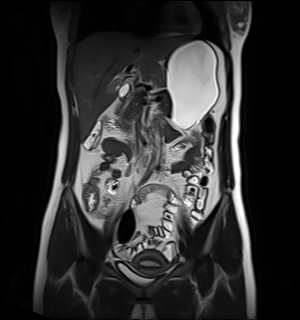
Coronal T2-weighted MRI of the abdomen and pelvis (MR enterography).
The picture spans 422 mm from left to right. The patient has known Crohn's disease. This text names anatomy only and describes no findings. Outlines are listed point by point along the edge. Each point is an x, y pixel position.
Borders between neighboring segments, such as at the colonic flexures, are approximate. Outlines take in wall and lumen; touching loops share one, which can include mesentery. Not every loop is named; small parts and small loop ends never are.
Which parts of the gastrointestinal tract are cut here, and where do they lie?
Stomach: outline (193, 39) (202, 39) (206, 41) (216, 52) (218, 59) (217, 80) (219, 86) (219, 96) (210, 110) (197, 123) (188, 129) (181, 130) (174, 126) (169, 120) (171, 100) (166, 87) (165, 63) (168, 55) (174, 48).
Duodenum, 2 separate parts: outline (126, 82) (130, 84) (131, 90) (128, 96) (122, 99) (118, 96) (117, 90) (123, 83); outline (156, 114) (161, 114) (164, 120) (154, 127) (152, 131) (154, 135) (152, 139) (150, 140) (148, 138) (147, 133) (153, 117).
The jejunum/ileum lies in 5 separate regions: outline (107, 137) (113, 137) (127, 144) (131, 150) (131, 157) (128, 160) (124, 154) (122, 154) (116, 158) (115, 162) (110, 165) (111, 168) (121, 171) (121, 175) (117, 179) (119, 183) (118, 188) (114, 195) (108, 193) (104, 184) (105, 180) (111, 175) (111, 172) (98, 169) (100, 163) (103, 161) (102, 155) (104, 153) (101, 143); outline (109, 119) (114, 119) (119, 121) (121, 123) (121, 126) (117, 129) (107, 128) (105, 126); outline (194, 131) (200, 135) (200, 150) (204, 154) (202, 162) (205, 165) (205, 172) (202, 171) (199, 176) (199, 187) (193, 204) (190, 206) (186, 206) (184, 204) (179, 206) (178, 211) (173, 219) (171, 234) (169, 237) (165, 238) (162, 242) (157, 244) (158, 248) (145, 249) (138, 253) (130, 261) (117, 257) (112, 251) (112, 247) (117, 241) (129, 247) (134, 247) (136, 244) (143, 240) (144, 236) (148, 238) (151, 236) (148, 232) (148, 226) (161, 225) (161, 218) (164, 210) (163, 206) (167, 201) (166, 196) (168, 188) (172, 190) (178, 198) (182, 198) (185, 190) (186, 179) (180, 172) (171, 173) (169, 170) (173, 163) (181, 161) (184, 158) (186, 150) (176, 150) (172, 147) (184, 138) (191, 139) (192, 133); outline (148, 184) (154, 185) (154, 189) (145, 195) (141, 203) (133, 208) (130, 208) (129, 205) (132, 197) (137, 194) (142, 187); outline (165, 121) (180, 133) (178, 137) (168, 143) (164, 141) (164, 138) (161, 132) (161, 127).
The ascending colon appears in 2 parts: outline (94, 170) (98, 172) (99, 178) (99, 181) (96, 185) (99, 192) (98, 202) (96, 205) (84, 204) (81, 190) (83, 188) (84, 184) (87, 182) (92, 171); outline (102, 116) (105, 116) (105, 118) (102, 120) (102, 131) (99, 141) (94, 148) (87, 150) (83, 146) (83, 141) (89, 134) (96, 121).
The transverse colon lies in 2 separate regions: outline (203, 176) (208, 178) (206, 186) (200, 186) (200, 180) (202, 179) (201, 178); outline (208, 113) (210, 113) (213, 117) (215, 122) (215, 131) (212, 133) (203, 133) (201, 123) (202, 119).
Descending colon, 2 separate parts: outline (200, 187) (207, 188) (206, 199) (199, 199) (197, 197); outline (201, 133) (214, 133) (214, 141) (209, 146) (213, 150) (213, 170) (209, 174) (206, 173) (206, 165) (203, 162) (203, 157) (205, 154) (203, 151) (203, 146) (205, 144).
The sigmoid colon lies in 3 separate regions: outline (128, 209) (131, 209) (133, 212) (135, 219) (135, 229) (130, 240) (122, 243) (119, 242) (117, 239) (117, 230) (123, 213); outline (168, 241) (173, 241) (175, 243) (175, 248) (177, 253) (176, 257) (171, 262) (167, 261) (162, 253) (162, 250); outline (197, 198) (199, 200) (206, 200) (201, 220) (193, 225) (190, 219) (190, 212) (194, 207) (194, 203).